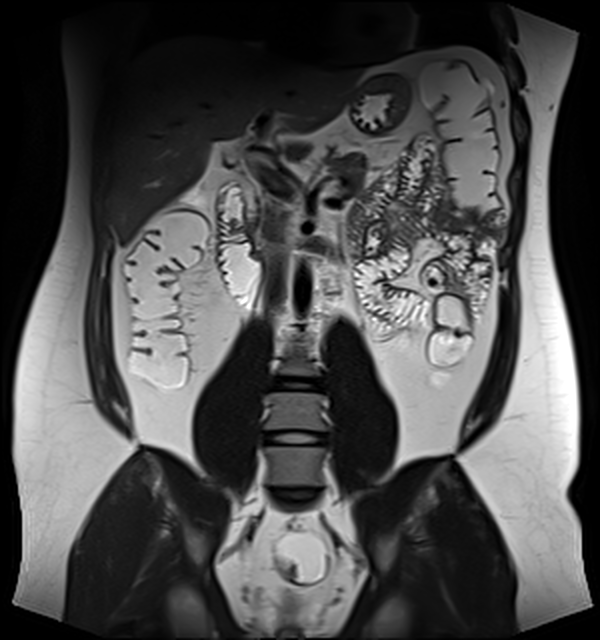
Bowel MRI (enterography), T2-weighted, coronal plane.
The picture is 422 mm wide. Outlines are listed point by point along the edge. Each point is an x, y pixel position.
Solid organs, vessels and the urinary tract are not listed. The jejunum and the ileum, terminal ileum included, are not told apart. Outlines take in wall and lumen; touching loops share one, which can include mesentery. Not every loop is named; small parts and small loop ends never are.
Seen on this image: the stomach on the left side, the duodenum on the right side, the small intestine on the left side, the ascending colon on the right side, the transverse colon on the left side, the descending colon on the left side and the sigmoid colon.
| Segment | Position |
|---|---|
| stomach | outline (382, 72) (397, 72) (405, 76) (411, 84) (413, 99) (405, 119) (397, 127) (385, 135) (372, 137) (354, 127) (348, 117) (348, 102) (352, 92) (366, 78) |
| duodenum | outline (224, 182) (237, 182) (243, 188) (247, 202) (247, 233) (263, 264) (255, 311) (240, 307) (230, 297) (216, 267) (214, 200) (216, 190) |
| small intestine | outline (424, 132) (431, 134) (437, 142) (437, 157) (451, 207) (476, 220) (503, 210) (507, 225) (493, 260) (491, 289) (477, 317) (459, 291) (446, 289) (430, 293) (420, 283) (420, 268) (444, 251) (435, 239) (424, 237) (413, 246) (409, 269) (391, 283) (400, 288) (411, 288) (429, 300) (427, 321) (400, 331) (389, 341) (376, 341) (364, 323) (354, 293) (350, 259) (354, 256) (348, 253) (344, 224) (350, 206) (380, 170) (391, 166) (404, 146) (416, 134) |
| ascending colon | outline (178, 204) (201, 210) (211, 224) (211, 235) (201, 261) (179, 274) (181, 291) (177, 301) (183, 322) (181, 331) (189, 342) (191, 373) (183, 387) (160, 391) (130, 375) (126, 369) (132, 314) (120, 266) (140, 239) (144, 226) (162, 210) |
| transverse colon | outline (448, 58) (469, 62) (475, 73) (485, 80) (491, 92) (489, 109) (468, 107) (455, 99) (444, 99) (429, 113) (426, 111) (418, 97) (418, 72) (426, 62) |
| descending colon | outline (442, 292) (459, 292) (467, 300) (473, 318) (473, 345) (449, 370) (449, 377) (443, 383) (434, 383) (434, 366) (426, 361) (426, 338) (434, 329) (434, 298); outline (444, 100) (455, 100) (468, 108) (491, 108) (495, 114) (501, 150) (497, 193) (503, 207) (481, 219) (454, 209) (448, 197) (438, 157) (440, 140) (434, 133) (430, 117) (430, 112) |
| sigmoid colon | outline (288, 530) (311, 530) (325, 540) (329, 550) (329, 573) (323, 581) (302, 587) (282, 577) (274, 563) (274, 544) |